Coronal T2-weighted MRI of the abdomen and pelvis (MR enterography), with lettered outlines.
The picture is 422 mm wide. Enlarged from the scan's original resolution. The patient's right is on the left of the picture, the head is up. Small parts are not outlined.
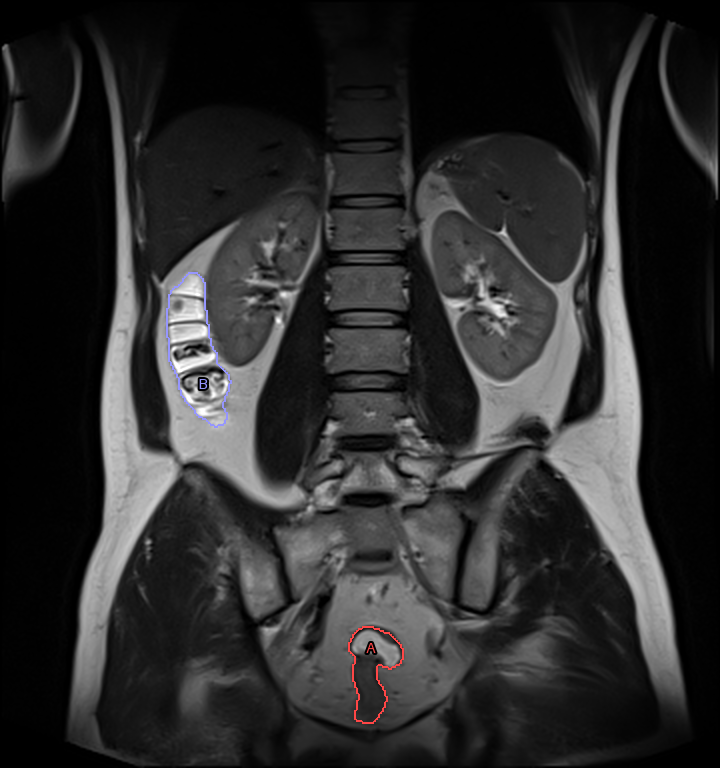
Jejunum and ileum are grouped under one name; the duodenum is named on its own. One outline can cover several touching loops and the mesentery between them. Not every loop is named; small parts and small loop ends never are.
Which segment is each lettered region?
A: rectum
B: ascending colon